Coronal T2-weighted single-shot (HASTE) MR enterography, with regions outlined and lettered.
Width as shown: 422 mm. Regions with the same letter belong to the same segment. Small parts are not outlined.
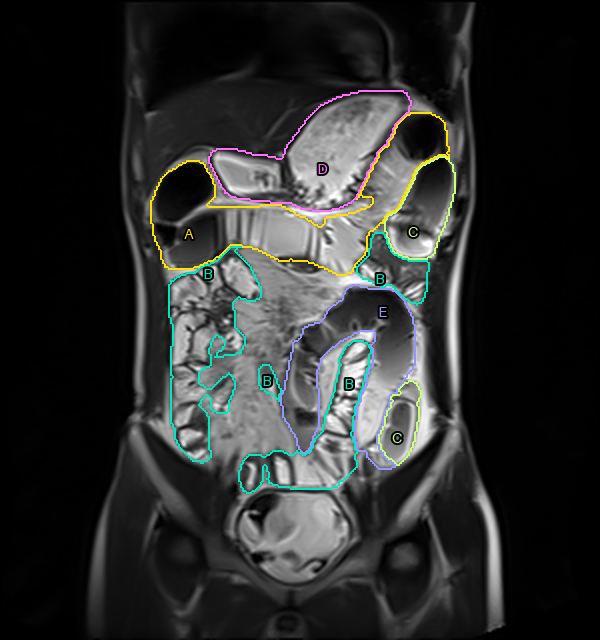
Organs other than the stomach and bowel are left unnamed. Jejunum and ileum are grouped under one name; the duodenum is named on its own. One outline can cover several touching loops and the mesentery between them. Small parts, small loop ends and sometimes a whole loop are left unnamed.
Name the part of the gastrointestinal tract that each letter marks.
A: transverse colon
B: small bowel
C: descending colon
D: stomach
E: sigmoid colon